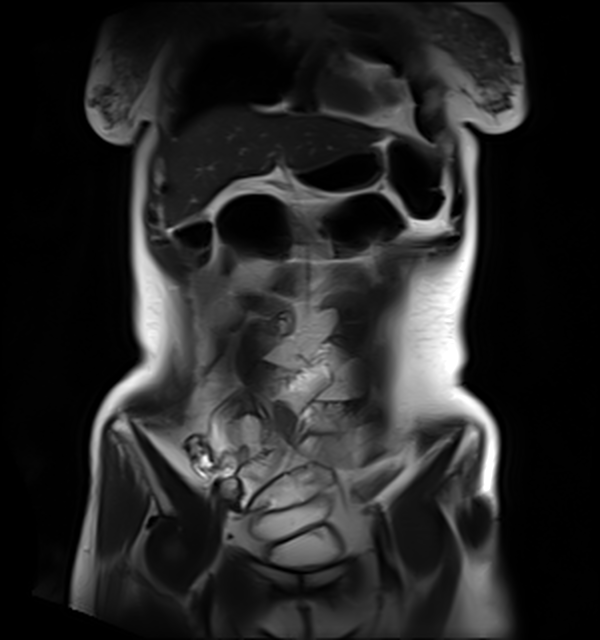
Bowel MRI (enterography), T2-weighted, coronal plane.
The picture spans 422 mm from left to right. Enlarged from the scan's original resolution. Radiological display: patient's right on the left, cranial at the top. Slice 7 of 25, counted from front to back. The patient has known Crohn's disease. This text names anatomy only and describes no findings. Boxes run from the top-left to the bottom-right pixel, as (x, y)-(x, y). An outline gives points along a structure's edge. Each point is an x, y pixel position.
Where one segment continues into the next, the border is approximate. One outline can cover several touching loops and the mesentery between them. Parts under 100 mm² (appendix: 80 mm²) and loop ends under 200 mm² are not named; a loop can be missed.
This slice shows the stomach, the small intestine (jejunum and ileum) on both sides of the midline, the transverse colon on both sides of the midline and the sigmoid colon on the patient's left.
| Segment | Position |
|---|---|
| stomach | box (298, 148)-(385, 193) |
| small intestine (jejunum and ileum) | outline (282, 264) (307, 264) (309, 273) (295, 284) (293, 297) (283, 298) (289, 302) (295, 318) (291, 333) (263, 355) (296, 374) (304, 371) (320, 349) (320, 342) (332, 333) (338, 310) (322, 307) (320, 300) (332, 292) (346, 289) (341, 281) (335, 287) (326, 285) (326, 280) (340, 266) (367, 266) (383, 284) (383, 303) (357, 353) (348, 355) (341, 345) (331, 348) (325, 360) (327, 367) (333, 370) (331, 385) (326, 385) (321, 391) (299, 395) (292, 393) (286, 385) (279, 392) (294, 408) (315, 408) (326, 402) (363, 406) (361, 425) (347, 433) (323, 434) (333, 444) (325, 465) (335, 472) (335, 481) (321, 488) (331, 500) (329, 513) (307, 527) (279, 537) (256, 537) (250, 533) (250, 524) (260, 512) (230, 511) (218, 495) (214, 482) (200, 477) (192, 469) (182, 446) (192, 434) (207, 438) (212, 412) (228, 396) (244, 389) (238, 375) (238, 354) (244, 334) (252, 322) (270, 319) (252, 307) (246, 290) (265, 290) (283, 298) (281, 293) (272, 289) (272, 282), minus the area inside outline (246, 416) (255, 416) (263, 424) (261, 451) (255, 455) (250, 455) (247, 445) (232, 447) (230, 439) (230, 428) and outline (286, 444) (293, 446) (302, 456) (309, 458) (309, 461) (291, 469) (280, 469) |
| transverse colon | box (174, 192)-(407, 275); box (388, 136)-(443, 219) |
| sigmoid colon | outline (378, 468) (384, 472) (397, 472) (403, 468) (403, 473) (373, 499) (356, 501) (350, 495) (350, 488) |